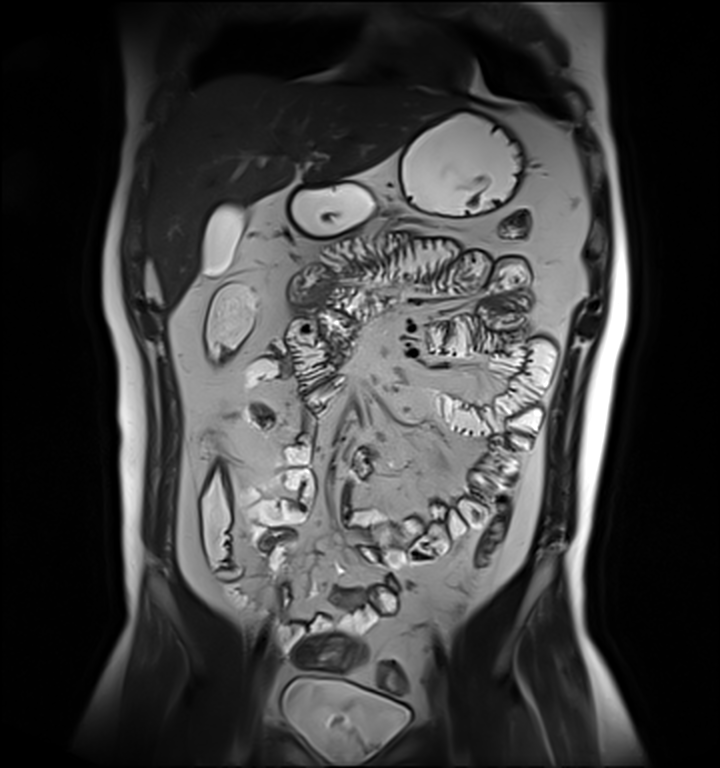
Coronal T2-weighted MRI of the abdomen and pelvis (MR enterography).
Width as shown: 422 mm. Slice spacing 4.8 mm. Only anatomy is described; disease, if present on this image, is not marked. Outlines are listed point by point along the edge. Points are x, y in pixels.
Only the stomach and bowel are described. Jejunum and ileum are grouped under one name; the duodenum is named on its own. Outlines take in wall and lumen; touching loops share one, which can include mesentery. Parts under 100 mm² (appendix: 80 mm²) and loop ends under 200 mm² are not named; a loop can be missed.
Seen on this image: the stomach on both sides of the midline, the small bowel on both sides of the midline, the ascending colon on the patient's right, the transverse colon on both sides of the midline, the descending colon on the patient's left and the sigmoid colon on both sides of the midline.
The stomach lies in 2 separate regions: outline 326,180 365,184 377,200 373,221 339,239 308,239 300,235 286,217 288,196 300,184; outline 460,106 495,118 519,138 525,156 523,183 507,203 481,217 428,215 408,205 402,195 398,187 398,158 406,140 426,120.
Small bowel, 5 separate parts: outline 218,458 227,464 225,473 233,494 229,565 241,570 235,581 241,593 249,596 255,604 249,613 228,601 222,584 212,575 202,557 198,500 206,474; outline 392,230 457,238 464,250 481,248 494,258 498,254 525,254 529,258 535,307 525,316 525,325 530,334 545,332 553,336 559,346 555,379 543,401 537,402 545,415 531,449 519,454 517,483 493,494 493,507 481,527 470,527 454,539 449,553 436,553 429,563 395,569 362,557 362,546 382,544 372,537 369,527 348,529 340,517 340,490 350,479 348,470 354,467 356,452 367,452 371,473 369,477 362,475 361,483 353,486 353,507 379,510 394,524 419,514 427,524 434,519 426,511 430,498 437,496 448,510 453,508 458,498 472,493 468,485 470,468 482,454 492,451 489,435 454,435 450,431 436,409 438,394 445,392 481,404 507,390 510,378 490,369 491,353 470,353 465,357 434,355 426,343 430,326 473,312 478,300 490,295 481,287 473,293 430,293 418,291 405,281 380,283 373,275 340,275 338,284 395,301 372,315 369,323 359,326 353,338 355,353 337,370 347,381 325,415 317,418 315,447 309,456 315,505 305,521 291,526 299,539 293,545 283,546 283,567 274,573 268,567 268,552 252,541 254,522 248,517 250,508 238,505 236,498 246,486 259,490 262,500 279,502 300,497 297,489 284,489 280,479 286,471 282,450 288,444 295,446 294,440 300,435 302,398 296,393 300,378 292,375 268,381 260,377 255,387 246,389 244,368 258,354 270,353 270,340 284,341 292,318 317,316 328,309 324,305 317,311 302,313 288,299 286,286 300,268 311,264 332,242 344,238 377,240; outline 250,402 263,402 273,410 275,421 271,427 260,429 254,425 248,413; outline 388,572 395,574 401,586 399,615 378,615 377,627 365,635 352,635 341,629 304,633 291,644 287,653 278,651 278,640 272,627 274,620 281,618 286,624 294,618 311,620 316,610 327,612 334,618 343,616 348,610 336,607 328,599 334,584 359,586 365,592 370,584 383,582 386,579 384,574; outline 278,582 289,582 291,584 291,597 289,598 289,611 287,613 278,611 278,604 280,603 280,598 276,591.
The ascending colon occupies outline 214,324 247,324 253,328 235,359 219,371 204,357 202,345 202,330.
The transverse colon lies in 2 separate regions: outline 232,278 249,284 259,294 259,317 251,325 214,323 204,327 202,318 210,296; outline 516,208 529,208 531,212 533,229 527,241 502,239 496,233 498,222.
The descending colon lies at outline 502,490 513,496 513,515 505,541 497,547 478,547 476,544 486,524 494,517 496,494.
Sigmoid colon, 3 separate parts: outline 324,632 347,632 363,640 373,654 371,659 347,673 304,671 296,667 288,657 292,644 304,634; outline 380,660 399,662 409,678 407,695 396,697 376,685 374,676; outline 482,546 495,548 495,551 489,556 489,565 476,571 472,565 472,552.